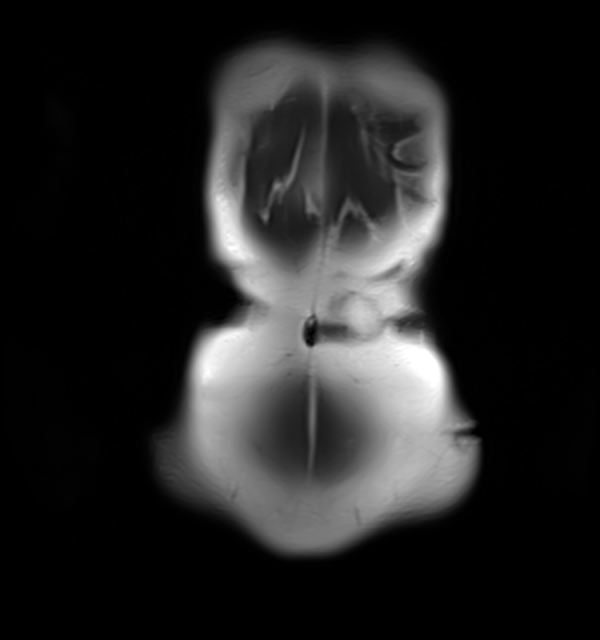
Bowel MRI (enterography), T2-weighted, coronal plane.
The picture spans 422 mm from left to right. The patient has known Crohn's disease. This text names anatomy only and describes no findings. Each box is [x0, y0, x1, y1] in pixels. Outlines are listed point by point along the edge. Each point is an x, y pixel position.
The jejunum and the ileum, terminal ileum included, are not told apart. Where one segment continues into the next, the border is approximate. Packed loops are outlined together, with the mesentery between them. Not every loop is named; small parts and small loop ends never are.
This image shows no part of the stomach, small intestine, colon or rectum.